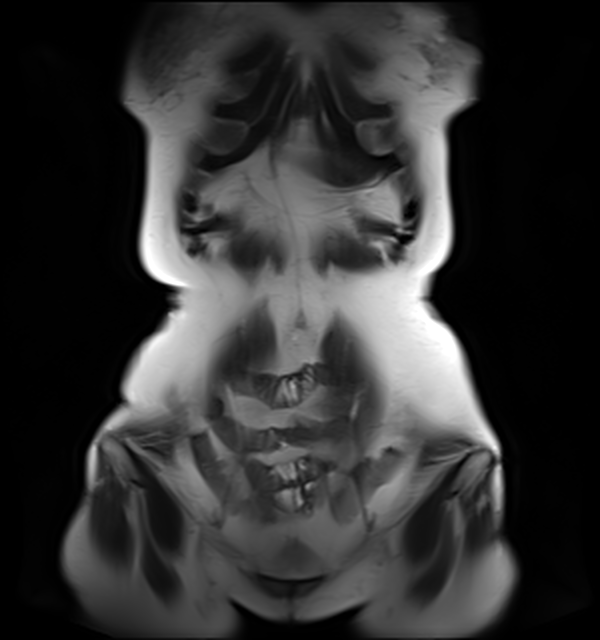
Bowel MRI (enterography), T2-weighted, coronal plane.
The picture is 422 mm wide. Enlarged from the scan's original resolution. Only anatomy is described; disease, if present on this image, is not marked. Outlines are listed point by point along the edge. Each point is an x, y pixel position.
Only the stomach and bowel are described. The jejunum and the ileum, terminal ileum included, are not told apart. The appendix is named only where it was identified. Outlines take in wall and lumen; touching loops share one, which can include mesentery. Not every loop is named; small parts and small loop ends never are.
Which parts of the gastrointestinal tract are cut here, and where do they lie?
The small intestine (jejunum and ileum) lies in 2 separate regions: outline 214,398 223,402 224,414 254,432 267,430 272,426 295,428 300,418 327,422 345,416 347,429 339,443 329,439 316,439 309,447 296,447 288,443 277,451 252,451 245,454 252,462 257,460 270,466 287,466 306,454 335,460 337,467 327,480 323,505 314,505 311,515 298,515 272,507 271,511 277,514 273,523 252,521 241,509 237,513 224,509 222,502 216,499 212,490 202,481 194,463 194,452 190,447 194,434 207,434 215,452 213,459 221,462 219,473 225,476 238,500 249,498 252,495 252,486 244,466 236,459 234,450 212,429 212,422 204,419; outline 316,364 327,368 329,383 316,381 303,403 289,409 272,409 269,403 260,401 259,397 234,391 238,378 244,372 287,376 299,372 304,366 311,368.
Sigmoid colon: outline 384,446 397,448 403,454 397,475 367,496 359,515 351,523 340,525 330,511 330,496 334,488 342,485 362,458 375,458.